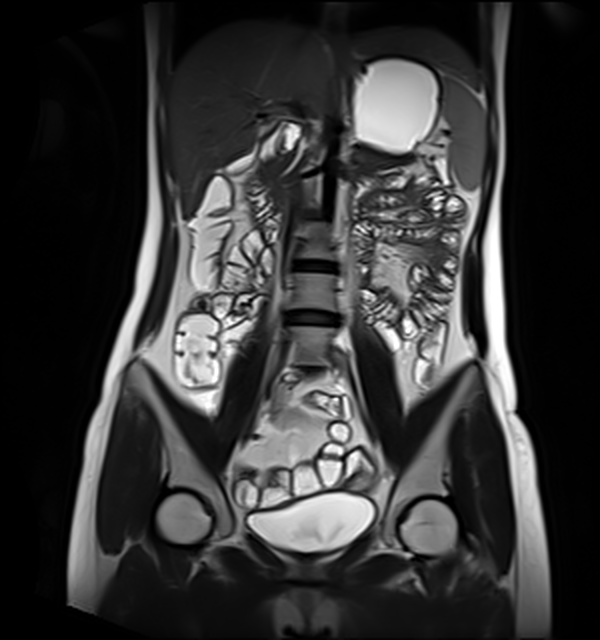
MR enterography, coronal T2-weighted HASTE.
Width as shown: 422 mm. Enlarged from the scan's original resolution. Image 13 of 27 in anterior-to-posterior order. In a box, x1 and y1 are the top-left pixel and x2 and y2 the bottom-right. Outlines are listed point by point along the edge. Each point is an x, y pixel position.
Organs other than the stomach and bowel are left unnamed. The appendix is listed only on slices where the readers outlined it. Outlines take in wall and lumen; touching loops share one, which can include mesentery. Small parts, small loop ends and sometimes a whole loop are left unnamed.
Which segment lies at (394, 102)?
Stomach.
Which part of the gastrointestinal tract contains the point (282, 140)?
Duodenum.
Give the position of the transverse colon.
Box x1=186 y1=174 x2=235 y2=293.
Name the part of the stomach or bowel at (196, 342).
Ascending colon.
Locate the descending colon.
Outline 438,320 445,320 449,326 441,365 418,355 418,340; outline 430,154 441,154 442,156 445,156 447,167 449,168 451,179 453,180 453,185 451,187 444,185 440,181 438,174 430,167 430,162 428,161 428,156.
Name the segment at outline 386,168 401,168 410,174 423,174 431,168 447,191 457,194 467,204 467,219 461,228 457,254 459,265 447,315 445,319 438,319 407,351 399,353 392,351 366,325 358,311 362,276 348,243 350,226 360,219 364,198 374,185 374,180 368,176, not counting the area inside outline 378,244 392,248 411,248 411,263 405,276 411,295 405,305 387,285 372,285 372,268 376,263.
Small intestine.
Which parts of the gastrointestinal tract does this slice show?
This slice shows the stomach on the patient's left, the duodenum on both sides of the midline, the small intestine on both sides of the midline, the ascending colon on the patient's right, the transverse colon on the patient's right, the descending colon on the patient's left and the sigmoid colon on the patient's left.